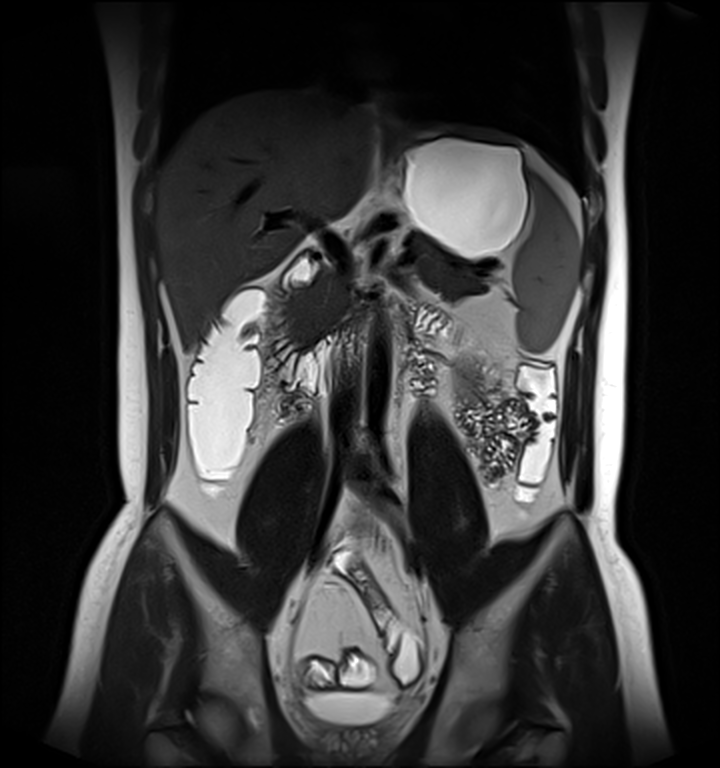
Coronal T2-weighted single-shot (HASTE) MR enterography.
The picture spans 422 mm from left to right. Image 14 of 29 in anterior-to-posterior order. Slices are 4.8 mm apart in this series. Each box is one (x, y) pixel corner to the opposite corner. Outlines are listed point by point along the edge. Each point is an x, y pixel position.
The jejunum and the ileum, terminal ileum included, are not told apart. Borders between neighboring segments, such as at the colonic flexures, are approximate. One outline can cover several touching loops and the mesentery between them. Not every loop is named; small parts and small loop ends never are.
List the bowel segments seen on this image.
This slice shows the stomach on the left side, the duodenum on both sides, the jejunum/ileum on both sides, the ascending colon on the right side, the descending colon on the left side and the sigmoid colon.
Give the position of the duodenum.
Outline 308,246 321,254 321,271 311,285 294,293 285,304 289,331 302,348 311,346 348,318 375,312 369,320 361,355 349,367 340,365 327,391 317,397 308,397 299,387 289,393 282,391 284,380 264,367 266,344 260,333 270,290 290,260; box (386, 300) to (419, 327).
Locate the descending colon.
Box (514, 358) to (559, 505).
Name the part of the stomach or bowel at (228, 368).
Ascending colon.
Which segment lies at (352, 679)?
Jejunum/ileum.